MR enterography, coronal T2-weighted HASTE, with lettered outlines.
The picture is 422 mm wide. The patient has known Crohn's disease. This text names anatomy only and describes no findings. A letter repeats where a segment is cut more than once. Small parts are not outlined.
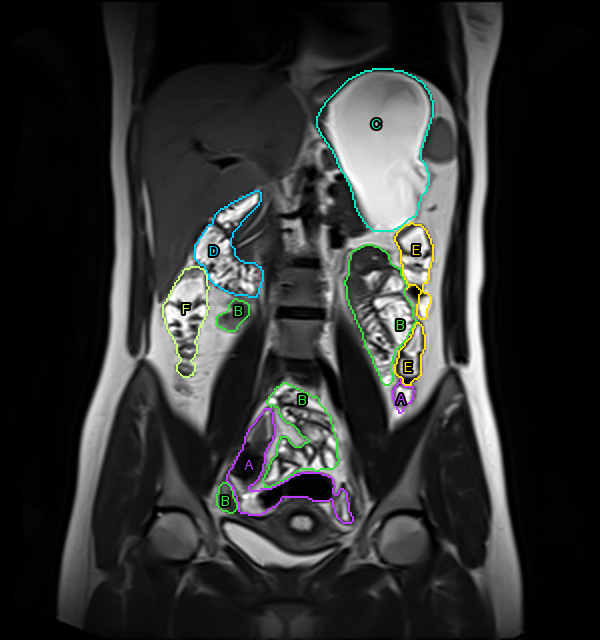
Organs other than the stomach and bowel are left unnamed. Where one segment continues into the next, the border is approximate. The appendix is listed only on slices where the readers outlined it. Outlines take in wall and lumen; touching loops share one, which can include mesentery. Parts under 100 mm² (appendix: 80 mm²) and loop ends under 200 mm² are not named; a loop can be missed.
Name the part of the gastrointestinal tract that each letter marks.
A: sigmoid colon
B: small intestine
C: stomach
D: duodenum
E: descending colon
F: ascending colon